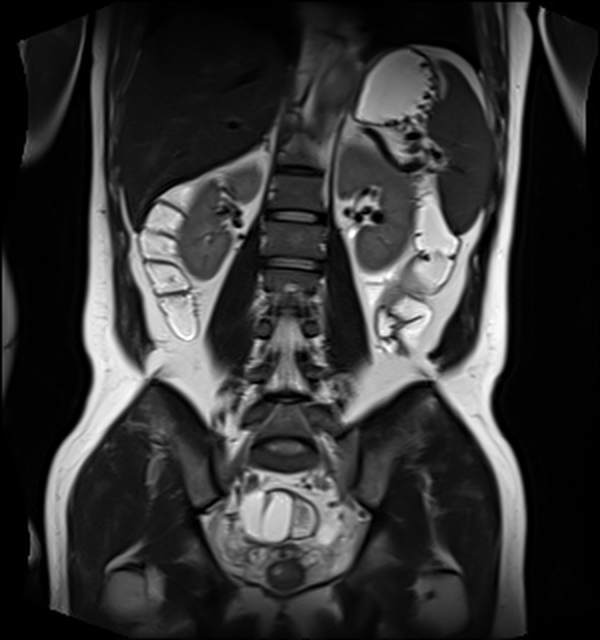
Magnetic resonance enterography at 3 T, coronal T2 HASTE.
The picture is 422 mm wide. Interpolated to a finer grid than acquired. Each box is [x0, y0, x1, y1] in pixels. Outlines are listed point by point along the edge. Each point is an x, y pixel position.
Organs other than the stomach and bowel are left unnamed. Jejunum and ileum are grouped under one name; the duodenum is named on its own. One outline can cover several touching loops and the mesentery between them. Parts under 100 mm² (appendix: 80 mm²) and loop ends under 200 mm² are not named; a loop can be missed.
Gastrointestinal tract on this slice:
- Stomach: box [352, 46, 439, 133]
- Small intestine: outline 400,294 411,294 433,306 433,319 419,338 419,347 413,355 408,355 394,337 396,328 406,320 396,319 388,309 392,298
- Ascending colon: outline 174,184 189,184 193,190 185,219 175,236 175,263 191,284 199,314 199,331 191,341 178,339 168,329 144,273 136,243 148,208
- Descending colon: outline 424,190 433,190 437,194 447,225 461,238 461,249 455,269 439,293 427,297 400,293 387,304 389,313 396,320 405,320 395,328 393,337 407,357 392,357 374,339 374,312 386,284 400,273 414,253 414,208 418,194
- Sigmoid colon: box [238, 488, 335, 547]
- Rectum: box [266, 544, 305, 593]